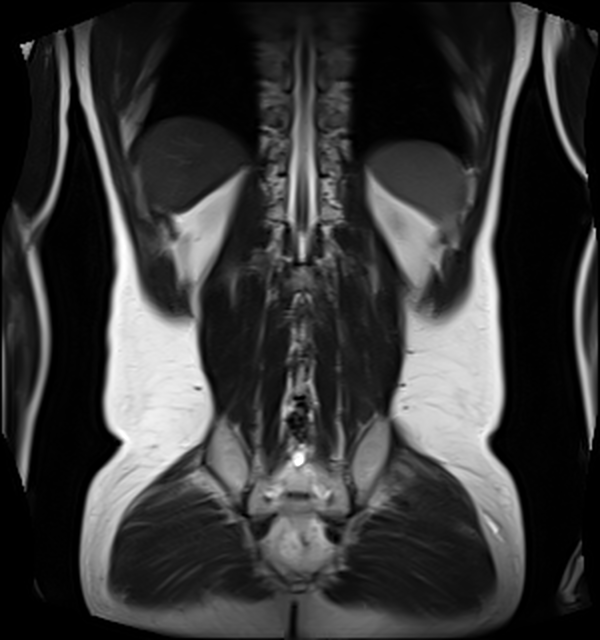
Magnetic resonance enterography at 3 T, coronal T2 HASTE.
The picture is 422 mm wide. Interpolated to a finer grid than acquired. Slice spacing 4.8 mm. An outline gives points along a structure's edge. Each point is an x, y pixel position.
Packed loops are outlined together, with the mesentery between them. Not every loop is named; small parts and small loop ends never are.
Seen on this image: the rectum.
Rectum: outline 286,530 297,530 307,542 307,551 297,563 284,561 278,553 280,536.